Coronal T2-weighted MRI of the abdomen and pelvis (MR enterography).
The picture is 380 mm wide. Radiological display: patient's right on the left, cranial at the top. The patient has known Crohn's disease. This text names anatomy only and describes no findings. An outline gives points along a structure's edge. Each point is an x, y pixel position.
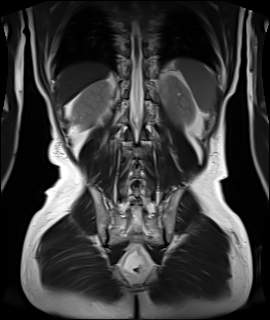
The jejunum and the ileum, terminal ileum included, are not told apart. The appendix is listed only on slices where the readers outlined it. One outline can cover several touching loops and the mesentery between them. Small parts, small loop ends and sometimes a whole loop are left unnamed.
This slice shows the rectum.
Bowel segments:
- Rectum: outline 138,248 139,248 140,253 146,257 147,262 139,269 137,275 133,276 122,269 122,263 129,252